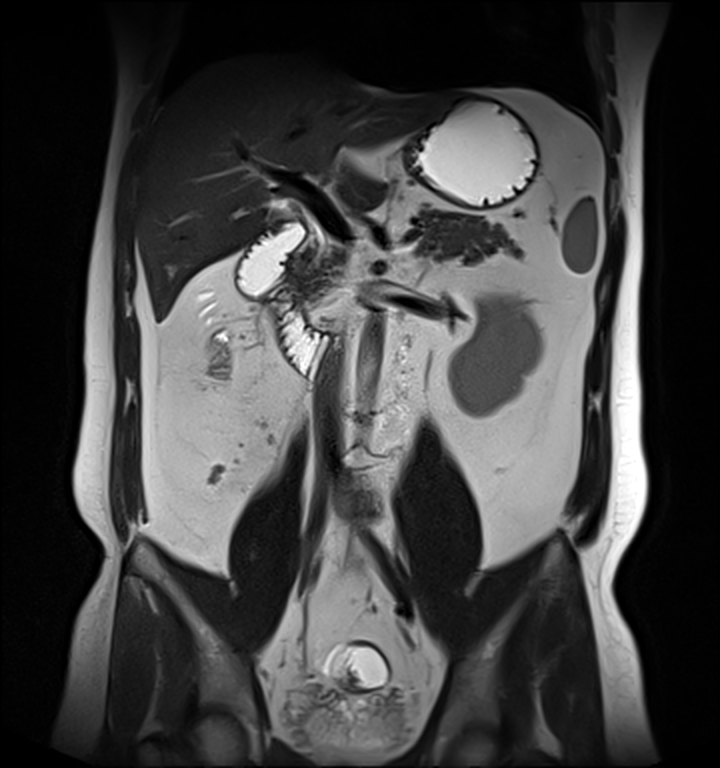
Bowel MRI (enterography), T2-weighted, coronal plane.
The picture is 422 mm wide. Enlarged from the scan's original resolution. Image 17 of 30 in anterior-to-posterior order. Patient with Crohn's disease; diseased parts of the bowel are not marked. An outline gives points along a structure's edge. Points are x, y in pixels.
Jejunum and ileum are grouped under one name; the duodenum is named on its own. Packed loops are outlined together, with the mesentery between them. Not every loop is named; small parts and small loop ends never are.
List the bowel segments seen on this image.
Seen on this image: the stomach on the left side, the duodenum, the cecum on the right side, the ascending colon on the right side and the sigmoid colon.
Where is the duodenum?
Outline (290, 218) (303, 220) (309, 237) (289, 256) (285, 283) (316, 328) (343, 336) (343, 349) (323, 362) (317, 381) (304, 379) (288, 365) (278, 351) (274, 324) (266, 308) (259, 301) (242, 297) (234, 285) (234, 266) (248, 246) (264, 230).
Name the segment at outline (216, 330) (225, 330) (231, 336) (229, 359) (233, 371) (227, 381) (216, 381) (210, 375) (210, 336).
Cecum.
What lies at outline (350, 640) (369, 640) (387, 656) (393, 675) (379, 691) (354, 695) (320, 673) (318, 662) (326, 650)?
Sigmoid colon.
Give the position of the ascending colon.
Outline (208, 286) (219, 290) (221, 301) (217, 304) (217, 323) (204, 331) (192, 311) (192, 296) (196, 290).
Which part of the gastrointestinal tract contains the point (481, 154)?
Stomach.